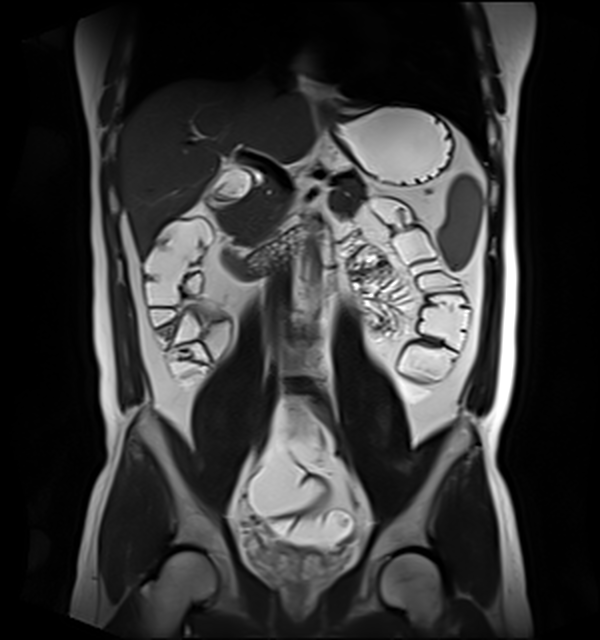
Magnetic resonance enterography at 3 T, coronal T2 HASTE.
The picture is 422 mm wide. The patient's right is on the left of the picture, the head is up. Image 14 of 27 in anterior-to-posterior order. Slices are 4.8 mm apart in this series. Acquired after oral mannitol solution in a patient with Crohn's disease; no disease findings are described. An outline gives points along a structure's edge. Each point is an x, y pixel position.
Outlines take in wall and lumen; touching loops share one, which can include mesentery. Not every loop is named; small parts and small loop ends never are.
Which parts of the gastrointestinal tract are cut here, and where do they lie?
Seen on this image: the stomach on the left side, the duodenum, the jejunum/ileum on both sides, the cecum on the right side, the ascending colon on the right side, the transverse colon on the left side, the descending colon on the left side, the sigmoid colon on both sides and the rectum.
Stomach: outline 382,104 417,106 433,112 449,126 455,149 451,163 443,173 415,187 394,187 372,179 342,153 330,137 332,122 340,116 359,114.
Duodenum, 2 separate parts: outline 234,166 251,170 255,176 255,187 247,197 233,205 217,211 206,207 204,198 210,182 222,170; outline 298,224 307,228 307,235 299,253 263,279 253,283 238,283 224,271 220,263 220,250 224,246 229,246 240,254 247,254.
The jejunum/ileum appears in 3 parts: outline 194,306 204,324 213,324 222,314 227,314 231,320 231,331 219,359 213,365 207,369 190,371 185,377 176,377 170,366 160,359 166,347 164,340 172,339 180,310 187,312; outline 196,268 203,272 205,289 201,299 190,299 182,291 182,276; outline 352,230 359,230 370,244 377,246 409,286 411,301 399,318 401,331 397,337 376,339 366,325 358,294 350,289 340,246.
The cecum lies at outline 158,296 175,296 181,302 175,327 171,330 171,339 160,337 152,327 148,315 150,302.
The ascending colon lies at outline 196,216 203,216 211,224 211,241 205,244 207,251 201,254 193,269 181,276 181,291 175,295 158,295 148,301 144,297 146,276 142,273 146,252 160,241 164,224.
The transverse colon occupies outline 382,194 403,200 401,225 384,225 370,211 370,198.
Descending colon: outline 404,202 413,208 419,223 429,232 441,267 461,282 471,306 467,341 453,371 441,385 431,390 425,401 416,401 413,405 400,393 392,377 402,346 416,337 414,324 422,303 422,294 414,285 414,278 396,257 388,241 390,230 386,226 397,228 402,225.
The sigmoid colon is seen at outline 270,444 281,444 308,472 317,474 301,478 303,481 289,504 289,511 347,510 355,520 355,531 349,541 329,551 296,545 288,539 288,526 296,519 295,515 268,519 250,509 246,501 246,482 256,471 260,456.
The rectum occupies outline 318,474 329,482 327,501 309,511 290,511 290,504 304,481 302,478.